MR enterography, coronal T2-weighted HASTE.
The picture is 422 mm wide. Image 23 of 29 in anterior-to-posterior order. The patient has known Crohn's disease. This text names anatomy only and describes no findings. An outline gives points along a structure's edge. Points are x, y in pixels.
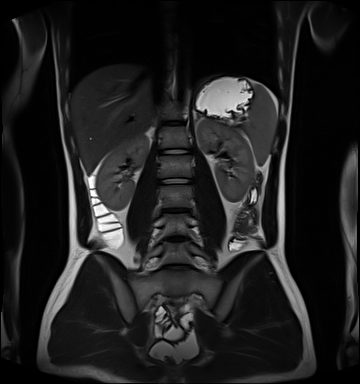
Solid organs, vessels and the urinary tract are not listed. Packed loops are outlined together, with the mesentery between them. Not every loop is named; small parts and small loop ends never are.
Gastrointestinal tract on this slice:
- Stomach: outline 224,75 245,78 251,84 254,96 249,109 239,116 226,119 207,117 196,111 193,106 196,93 208,81
- Small intestine (jejunum and ileum): outline 183,304 188,304 195,316 192,324 188,326 186,333 181,338 174,341 164,337 156,337 153,332 153,326 154,314 158,306 161,305 167,309 172,323 178,327 180,322 176,315 180,306; outline 254,206 257,211 258,218 256,232 242,236 237,235 233,231 237,213 241,207 246,208; outline 254,185 256,189 255,203 254,204 250,204 249,203 250,189
- Ascending colon: outline 100,163 101,163 95,175 96,192 105,206 117,217 123,228 124,239 117,248 108,246 99,236 90,201 87,178 93,173
- Descending colon: outline 246,235 254,235 255,237 251,238 245,245 236,251 228,250 227,243 231,236 242,237; outline 257,171 260,171 263,177 263,179 261,183 260,193 258,195 258,198 256,203 253,206 244,207 243,206 244,202 249,196 248,203 250,205 254,205 256,203 257,189 255,185 255,178 256,177
- Sigmoid colon: outline 161,302 174,303 177,305 177,311 175,316 179,322 178,326 176,326 173,323 170,312 165,306 161,304
- Rectum: outline 190,325 195,328 196,338 201,349 200,353 195,358 177,366 170,366 148,356 148,349 156,340 163,338 171,342 178,341 187,333